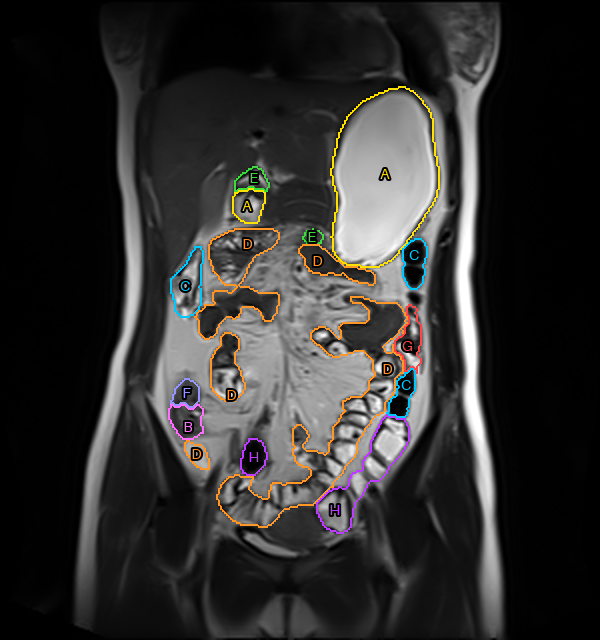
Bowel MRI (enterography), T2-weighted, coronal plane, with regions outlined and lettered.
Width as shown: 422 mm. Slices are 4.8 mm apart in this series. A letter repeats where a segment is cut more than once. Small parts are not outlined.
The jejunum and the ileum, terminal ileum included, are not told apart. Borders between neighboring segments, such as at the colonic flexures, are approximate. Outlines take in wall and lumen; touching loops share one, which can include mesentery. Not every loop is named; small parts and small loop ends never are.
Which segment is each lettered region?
A: stomach
B: cecum
C: transverse colon
D: small bowel
E: duodenum
F: ascending colon
G: descending colon
H: sigmoid colon